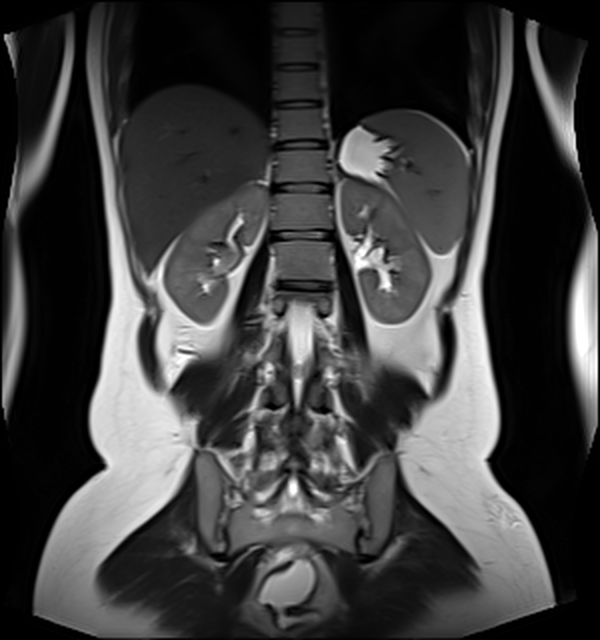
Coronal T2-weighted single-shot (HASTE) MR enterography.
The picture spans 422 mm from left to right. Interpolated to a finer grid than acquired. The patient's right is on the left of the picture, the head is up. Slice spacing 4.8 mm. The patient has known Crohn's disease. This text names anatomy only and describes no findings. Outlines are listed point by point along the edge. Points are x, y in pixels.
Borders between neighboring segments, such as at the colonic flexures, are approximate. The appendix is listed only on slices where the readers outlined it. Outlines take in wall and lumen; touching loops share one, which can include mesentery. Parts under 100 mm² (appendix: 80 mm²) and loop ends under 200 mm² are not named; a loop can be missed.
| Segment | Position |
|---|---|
| stomach | outline 358,124 399,142 401,155 383,183 366,183 348,177 336,165 336,150 342,136 |
| ascending colon | outline 176,312 185,316 187,323 195,330 195,341 201,346 199,355 192,357 181,371 172,369 170,363 170,348 178,341 |
| rectum | outline 300,556 313,560 317,566 317,589 305,607 315,610 319,621 299,631 282,631 274,625 272,614 258,603 256,590 266,572 |